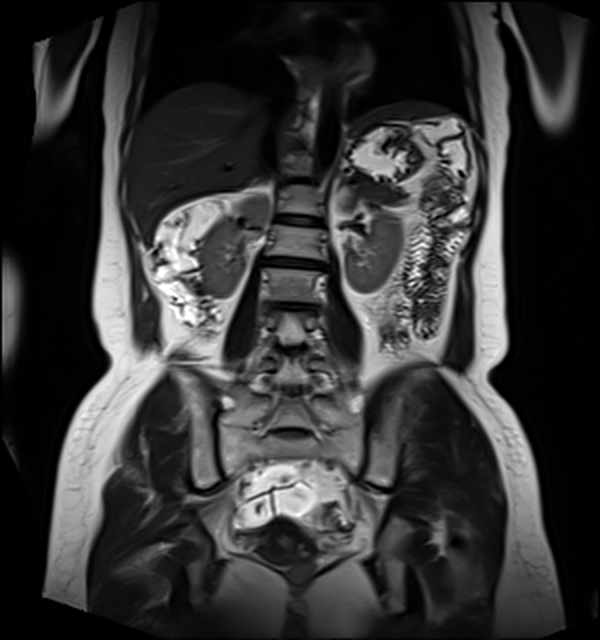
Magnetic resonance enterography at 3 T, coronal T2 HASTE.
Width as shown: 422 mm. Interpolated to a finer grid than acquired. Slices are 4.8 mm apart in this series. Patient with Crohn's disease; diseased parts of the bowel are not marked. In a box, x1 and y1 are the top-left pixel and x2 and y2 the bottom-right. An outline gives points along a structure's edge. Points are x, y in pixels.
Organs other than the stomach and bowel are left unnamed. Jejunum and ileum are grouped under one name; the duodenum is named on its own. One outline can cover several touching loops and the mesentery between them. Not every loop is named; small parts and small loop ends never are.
The stomach lies at box x1=346 y1=124 x2=423 y2=183.
Jejunum/ileum, 3 separate parts: box x1=240 y1=462 x2=319 y2=527; outline 468,216 467,243 449,264 449,281 437,337 431,343 414,341 410,332 396,323 398,290 394,282 402,267 406,236 418,222 429,222 434,230 441,230 463,224; outline 438,168 454,186 461,186 465,190 465,201 448,205 430,217 422,207 422,180.
The ascending colon occupies box x1=150 y1=196 x2=223 y2=341.
The transverse colon is seen at box x1=414 y1=116 x2=463 y2=145.
The descending colon lies in 3 separate regions: box x1=380 y1=324 x2=409 y2=353; outline 464,202 467,202 471,211 463,223 441,229 434,229 430,225 430,218 434,214 448,206; outline 462,136 471,156 471,171 465,180 465,189 461,185 454,185 439,167 436,169 440,163 436,144 452,138 459,140.
The sigmoid colon occupies box x1=314 y1=502 x2=351 y2=533.